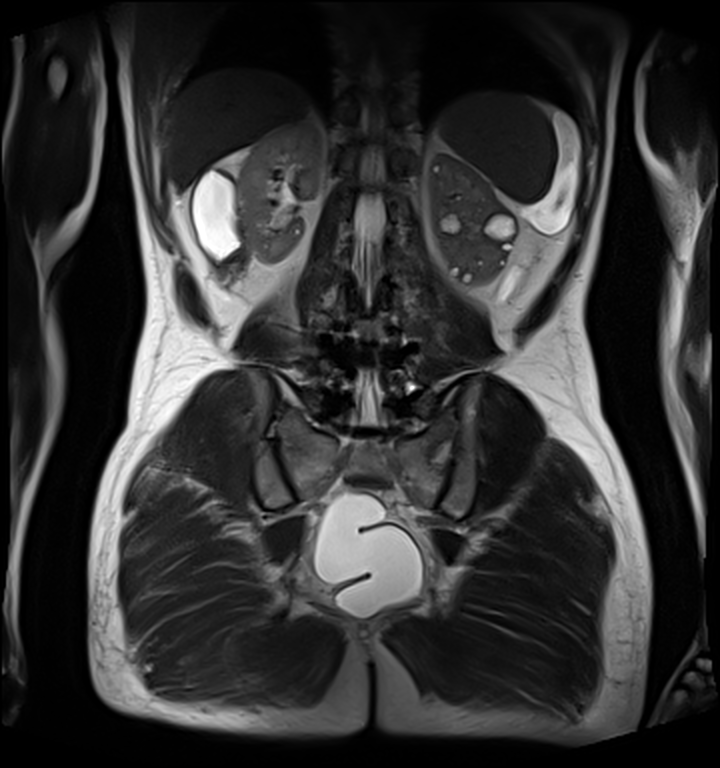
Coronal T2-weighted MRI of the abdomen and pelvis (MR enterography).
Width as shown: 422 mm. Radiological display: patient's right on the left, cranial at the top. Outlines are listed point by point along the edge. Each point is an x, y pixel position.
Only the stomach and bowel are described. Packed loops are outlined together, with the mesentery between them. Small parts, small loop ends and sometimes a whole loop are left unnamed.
Ascending colon: outline (212, 166) (227, 168) (235, 178) (239, 233) (249, 254) (243, 271) (229, 287) (222, 287) (212, 275) (196, 245) (188, 213) (196, 180).
The descending colon lies in 2 separate regions: outline (526, 260) (531, 260) (531, 265) (519, 289) (507, 303) (500, 303) (494, 292) (504, 272) (510, 264); outline (556, 110) (565, 110) (579, 128) (581, 177) (569, 225) (561, 233) (546, 237) (534, 231) (520, 217) (518, 210) (552, 189) (558, 150) (550, 116).
The sigmoid colon lies at outline (344, 490) (369, 492) (377, 496) (385, 507) (375, 503) (330, 503) (338, 492).
The rectum is seen at outline (328, 504) (381, 506) (387, 510) (390, 522) (403, 526) (415, 538) (423, 552) (425, 581) (421, 595) (413, 603) (386, 609) (369, 619) (354, 619) (334, 605) (334, 590) (318, 579) (310, 567) (314, 532).